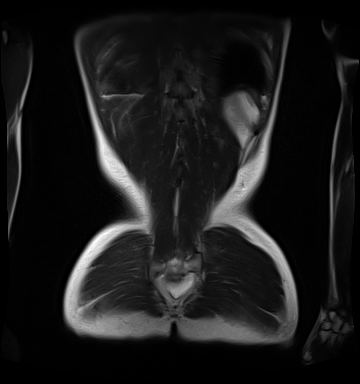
MR enterography, coronal T2-weighted HASTE.
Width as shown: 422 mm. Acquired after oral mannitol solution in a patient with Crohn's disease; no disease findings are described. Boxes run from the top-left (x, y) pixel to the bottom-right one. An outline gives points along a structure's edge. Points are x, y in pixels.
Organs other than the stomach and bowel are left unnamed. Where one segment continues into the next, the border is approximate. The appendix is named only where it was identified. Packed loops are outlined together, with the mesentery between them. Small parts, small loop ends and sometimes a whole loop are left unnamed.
The rectum occupies box (167, 275) to (193, 299).